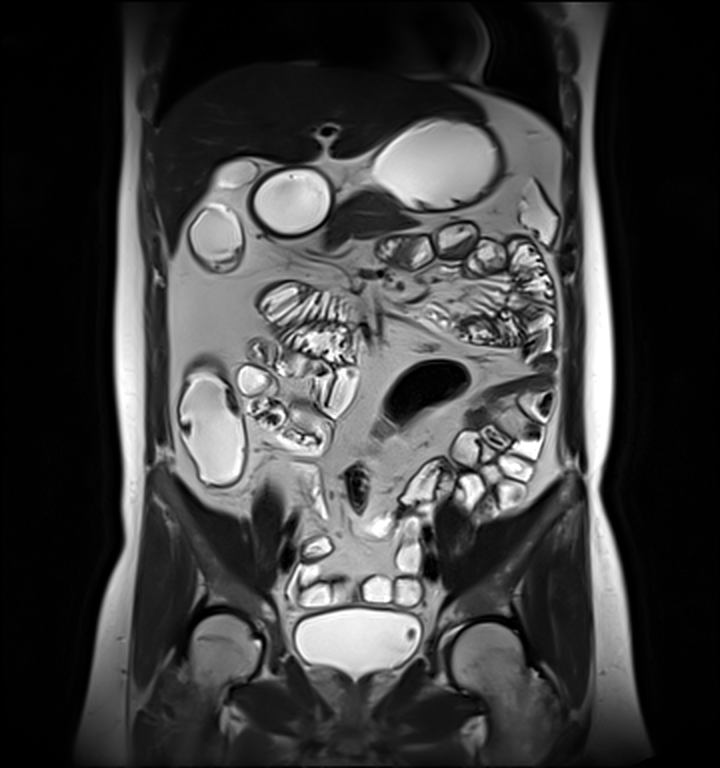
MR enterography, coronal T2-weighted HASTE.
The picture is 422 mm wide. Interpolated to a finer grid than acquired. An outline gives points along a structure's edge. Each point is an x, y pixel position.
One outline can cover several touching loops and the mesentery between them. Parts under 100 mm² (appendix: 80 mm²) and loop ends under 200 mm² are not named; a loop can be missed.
The slice passes through the stomach on both sides of the midline, the duodenum, the small intestine (jejunum and ileum) on both sides of the midline, the cecum to the right of the midline, the ascending colon to the right of the midline, the transverse colon to the right of the midline, the descending colon to the left of the midline and the sigmoid colon.
The stomach appears in 2 parts: outline 282,166 317,166 335,188 333,205 323,225 297,239 264,235 246,207 254,182 268,170; outline 430,116 481,122 497,134 505,152 505,175 495,191 479,203 443,213 410,211 389,193 364,181 364,166 384,142 412,122.
The duodenum lies at outline 388,236 401,236 403,240 403,253 393,263 384,263 374,255 376,242.
Small intestine (jejunum and ileum), 2 separate parts: outline 284,278 303,280 343,296 351,308 349,319 363,340 357,395 335,422 333,439 317,460 329,510 327,519 320,519 310,509 296,460 276,443 271,431 258,425 244,409 244,400 234,385 234,374 246,361 248,342 261,338 276,343 268,322 254,307 254,298 266,284, minus the area inside outline 278,378 309,378 311,399 300,397 286,405 278,397; outline 456,218 473,220 482,236 496,240 510,234 527,236 543,254 555,284 555,401 533,477 519,503 495,517 481,509 466,511 451,497 437,506 435,521 423,534 419,572 423,597 417,605 372,605 356,599 339,607 304,609 290,603 284,593 286,582 300,561 302,542 320,534 333,540 333,553 319,562 324,578 347,576 352,582 359,582 370,574 397,576 394,552 398,542 393,537 376,539 368,535 366,526 374,516 396,507 396,498 420,464 434,456 448,455 450,442 466,425 464,414 480,405 480,394 488,386 530,373 519,347 462,341 455,329 430,321 422,311 426,304 437,302 442,308 465,314 470,290 481,279 458,275 418,281 413,271 392,265 404,253 400,234 433,232.
The cecum lies at outline 198,454 241,454 249,476 247,487 239,495 218,495 196,481 192,475 192,460.
The ascending colon occupies outline 200,354 215,356 225,368 245,418 249,444 245,455 192,455 180,439 176,402 182,372.
The transverse colon is seen at outline 208,202 227,204 243,224 245,253 239,267 231,273 206,271 190,255 186,243 188,224.
The descending colon is seen at outline 544,188 561,216 559,237 553,242 551,251 546,251 536,234 516,217 518,196 523,194 526,198 535,198.
The sigmoid colon lies in 2 separate regions: outline 360,456 367,456 375,462 375,477 369,482 365,509 356,513 348,501 342,472; outline 434,358 461,364 469,376 469,385 455,399 414,415 397,437 376,445 374,426 386,419 384,400 394,382 416,362.